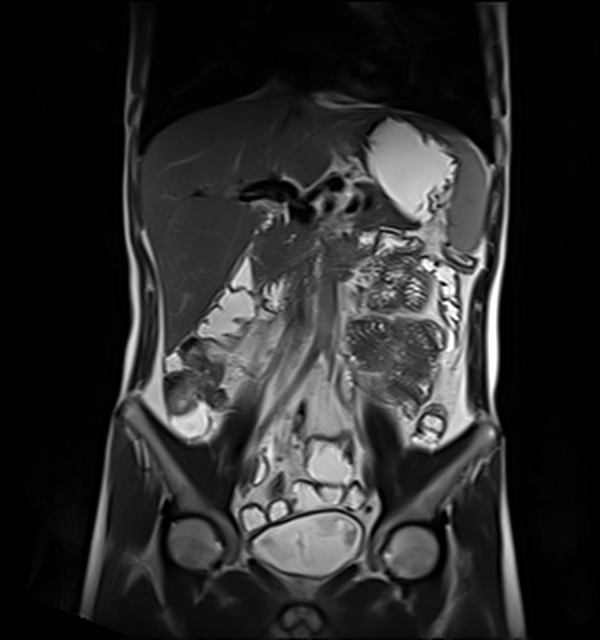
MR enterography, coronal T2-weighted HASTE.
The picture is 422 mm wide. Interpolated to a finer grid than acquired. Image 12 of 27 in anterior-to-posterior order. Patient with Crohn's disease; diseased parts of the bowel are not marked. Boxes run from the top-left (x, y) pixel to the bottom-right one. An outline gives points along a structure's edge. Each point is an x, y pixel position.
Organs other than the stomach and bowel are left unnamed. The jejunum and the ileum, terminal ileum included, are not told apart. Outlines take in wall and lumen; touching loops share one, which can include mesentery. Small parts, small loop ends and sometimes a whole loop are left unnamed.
{"stomach": "box (360, 114) to (459, 227)", "duodenum": "outline 264,210 277,210 283,214 283,219 269,233 254,239 252,230; outline 366,228 377,228 377,243 371,255 366,255 353,271 342,273 339,281 324,281 313,291 292,297 289,305 279,313 272,313 260,305 260,282 287,272 306,258 313,258 316,252 323,254 334,242 347,238 350,232", "small bowel": "box (162, 338) to (227, 439); outline 342,430 353,434 355,471 343,486 341,503 319,511 292,513 257,531 246,531 240,521 240,508 250,502 265,508 272,499 270,482 278,472 283,474 285,482 284,498 288,497 294,480 308,479 302,453 304,440 312,434 335,436; outline 268,434 275,440 275,453 279,459 269,464 269,473 259,485 250,485 248,478 254,467 254,458 260,451 260,440; box (294, 406) to (305, 433); box (336, 314) to (447, 419); box (352, 228) to (429, 313)", "cecum": "outline 172,350 177,350 181,354 183,367 177,371 170,371 164,379 160,373 162,358", "ascending colon": "outline 244,256 249,256 253,262 257,319 247,324 245,335 231,349 190,337", "transverse colon": "outline 418,256 435,256 446,264 453,264 459,270 457,287 461,290 461,335 451,353 446,351 448,332 438,305 440,290 428,277 428,272 422,271 416,265", "descending colon": "outline 446,242 450,248 457,250 460,254 471,256 477,260 477,267 473,273 460,273 460,270 453,263 446,261 446,256 440,249 440,246", "sigmoid colon": "box (340, 476) to (369, 511); box (410, 404) to (447, 449)"}